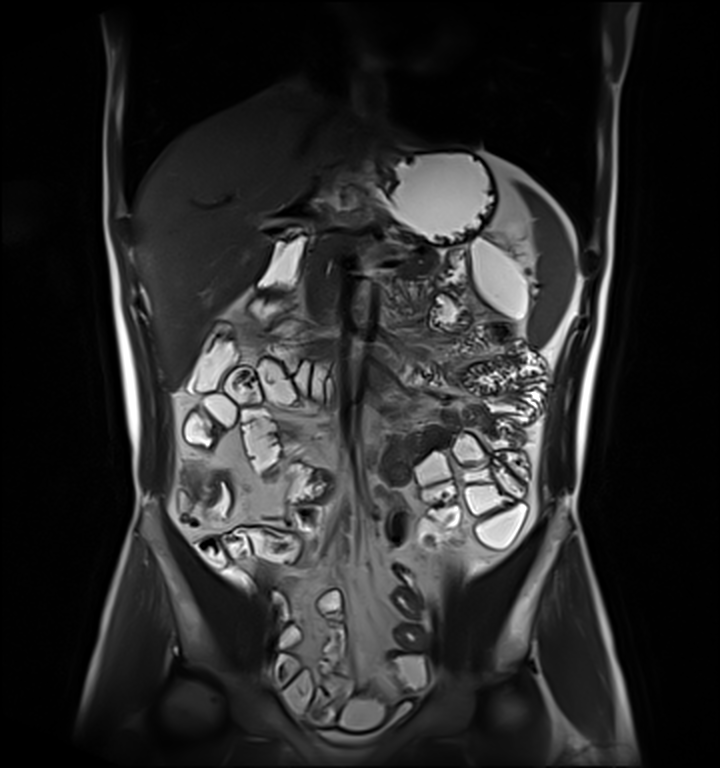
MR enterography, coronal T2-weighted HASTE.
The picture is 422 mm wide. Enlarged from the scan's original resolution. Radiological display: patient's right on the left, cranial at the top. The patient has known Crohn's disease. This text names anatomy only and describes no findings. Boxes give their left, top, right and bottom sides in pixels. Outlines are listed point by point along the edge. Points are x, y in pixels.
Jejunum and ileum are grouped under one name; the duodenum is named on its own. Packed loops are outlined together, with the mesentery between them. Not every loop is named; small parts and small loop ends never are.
Seen on this image: the stomach on both sides of the midline, the duodenum on both sides of the midline, the jejunum/ileum on both sides of the midline, the cecum on the patient's right, the transverse colon on the patient's right, the descending colon on the patient's left and the sigmoid colon on the patient's left.
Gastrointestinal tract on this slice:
- Stomach: box left=244, top=276, right=293, bottom=327; box left=368, top=148, right=499, bottom=247
- Duodenum: box left=260, top=232, right=309, bottom=287; box left=290, top=356, right=339, bottom=411; box left=382, top=276, right=421, bottom=307
- Jejunum/ileum: outline (280, 338) (293, 340) (299, 346) (301, 355) (289, 364) (289, 379) (301, 403) (287, 411) (276, 409) (275, 417) (299, 444) (302, 460) (331, 472) (333, 491) (323, 504) (315, 535) (305, 542) (301, 559) (295, 565) (276, 565) (257, 557) (240, 559) (237, 563) (251, 576) (251, 585) (242, 587) (206, 565) (194, 551) (194, 542) (240, 524) (287, 528) (290, 512) (284, 492) (254, 473) (244, 455) (237, 427) (230, 429) (213, 451) (200, 451) (182, 439) (182, 422) (202, 396) (222, 385) (232, 368) (255, 364) (266, 344); box left=188, top=470, right=235, bottom=519; outline (276, 588) (287, 596) (291, 617) (301, 628) (303, 637) (293, 653) (308, 668) (316, 667) (328, 637) (328, 624) (316, 611) (316, 598) (328, 588) (341, 590) (345, 598) (347, 657) (355, 677) (360, 684) (375, 688) (391, 704) (389, 717) (381, 727) (367, 733) (350, 733) (337, 727) (314, 727) (288, 713) (270, 673) (280, 629) (270, 599) (270, 592); box left=376, top=490, right=409, bottom=547; outline (450, 250) (465, 252) (473, 311) (492, 328) (513, 328) (547, 360) (549, 389) (541, 415) (527, 428) (525, 449) (531, 460) (527, 495) (516, 497) (498, 483) (492, 456) (477, 433) (467, 429) (456, 433) (447, 448) (447, 457) (463, 517) (449, 541) (426, 549) (416, 539) (416, 524) (426, 509) (416, 484) (410, 481) (392, 487) (378, 470) (392, 436) (407, 436) (428, 424) (437, 424) (442, 408) (459, 410) (474, 401) (469, 393) (446, 379) (446, 372) (455, 372) (472, 360) (462, 357) (447, 335) (428, 329) (417, 315) (404, 311) (416, 305) (426, 291) (426, 278) (440, 271) (444, 254); box left=386, top=648, right=429, bottom=693
- Cecum: box left=176, top=470, right=201, bottom=527
- Transverse colon: box left=186, top=320, right=239, bottom=393
- Descending colon: outline (464, 430) (473, 432) (489, 452) (491, 475) (499, 489) (514, 500) (525, 500) (529, 506) (521, 533) (505, 551) (490, 551) (472, 535) (474, 518) (462, 499) (460, 466) (450, 455) (452, 440); box left=466, top=230, right=531, bottom=329
- Sigmoid colon: box left=386, top=562, right=425, bottom=619; box left=392, top=622, right=425, bottom=653